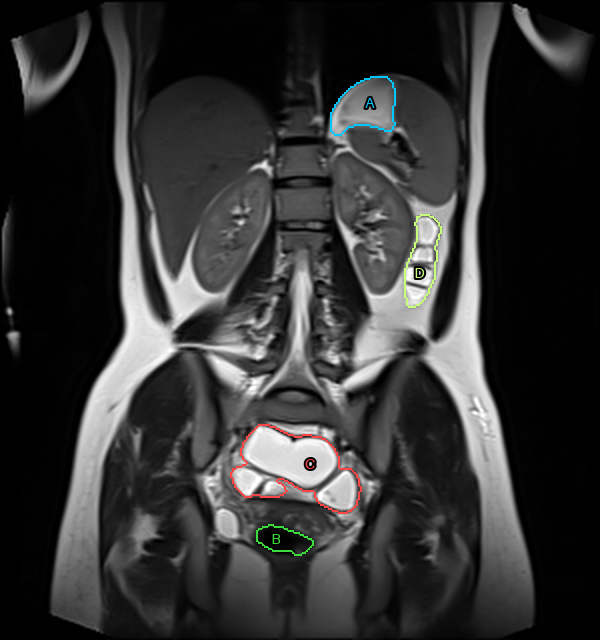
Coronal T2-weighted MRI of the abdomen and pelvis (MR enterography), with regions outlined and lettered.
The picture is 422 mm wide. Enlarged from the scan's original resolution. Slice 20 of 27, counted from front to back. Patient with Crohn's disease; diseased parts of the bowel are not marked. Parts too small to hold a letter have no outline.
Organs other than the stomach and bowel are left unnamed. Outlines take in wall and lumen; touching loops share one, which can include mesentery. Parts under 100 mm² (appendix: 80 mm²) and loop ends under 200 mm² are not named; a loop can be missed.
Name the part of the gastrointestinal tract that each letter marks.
A: stomach
B: rectum
C: sigmoid colon
D: descending colon